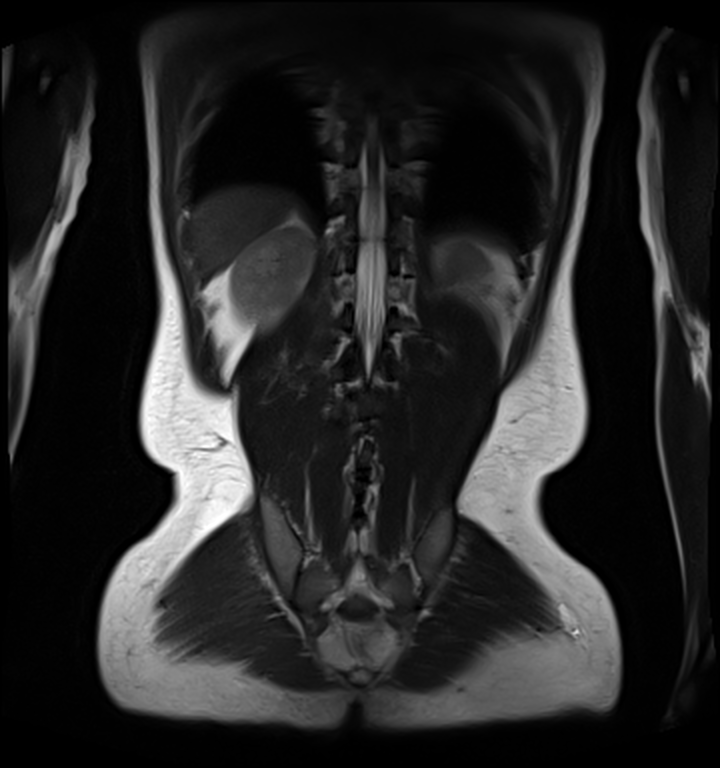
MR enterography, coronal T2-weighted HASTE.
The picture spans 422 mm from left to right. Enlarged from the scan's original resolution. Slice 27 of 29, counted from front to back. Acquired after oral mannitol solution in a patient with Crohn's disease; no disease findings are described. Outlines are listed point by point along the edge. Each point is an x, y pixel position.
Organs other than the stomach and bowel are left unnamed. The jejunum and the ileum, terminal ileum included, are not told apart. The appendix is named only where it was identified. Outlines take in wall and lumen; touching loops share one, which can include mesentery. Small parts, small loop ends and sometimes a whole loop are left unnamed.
None of the segments from stomach to rectum is seen here.